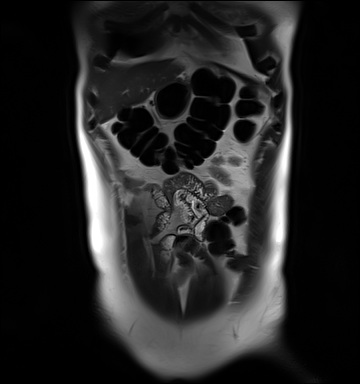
Coronal T2-weighted MRI of the abdomen and pelvis (MR enterography): 4 images, anterior to posterior.
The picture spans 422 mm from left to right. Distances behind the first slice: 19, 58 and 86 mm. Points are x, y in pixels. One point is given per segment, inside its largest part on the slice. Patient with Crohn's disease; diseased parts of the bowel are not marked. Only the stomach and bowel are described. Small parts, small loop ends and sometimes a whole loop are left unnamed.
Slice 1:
Stomach (171, 101), small intestine (201, 227), transverse colon (195, 139), sigmoid colon (218, 233).
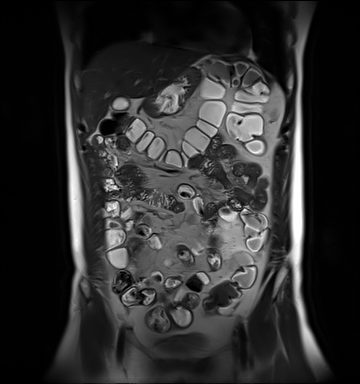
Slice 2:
Stomach (169, 100), small intestine (233, 213), cecum (119, 258), ascending colon (114, 235), transverse colon (244, 120), descending colon (256, 226), sigmoid colon (223, 295).
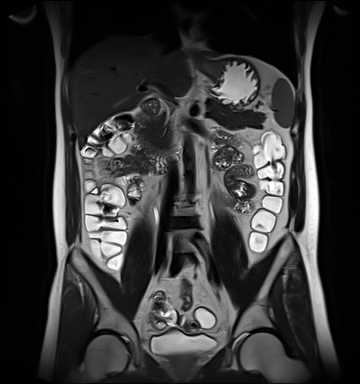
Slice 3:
Stomach (237, 83), duodenum (161, 162), small intestine (239, 192), cecum (114, 264), ascending colon (107, 230), transverse colon (125, 135), descending colon (268, 155), sigmoid colon (206, 319).
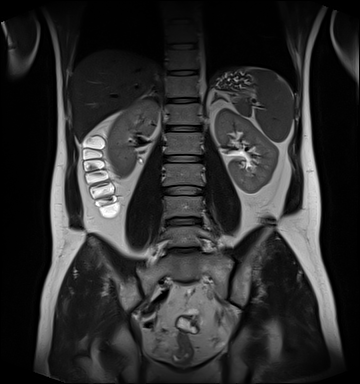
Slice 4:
Stomach (240, 79), ascending colon (102, 189), sigmoid colon (194, 314), rectum (185, 325).
Summary: stomach (slices 1, 2, 3 and 4); duodenum (slice 3); small intestine (slices 1, 2 and 3); cecum (slices 2 and 3); ascending colon (slices 2, 3 and 4); transverse colon (slices 1, 2 and 3); descending colon (slices 2 and 3); sigmoid colon (slices 1, 2, 3 and 4); rectum (slice 4).